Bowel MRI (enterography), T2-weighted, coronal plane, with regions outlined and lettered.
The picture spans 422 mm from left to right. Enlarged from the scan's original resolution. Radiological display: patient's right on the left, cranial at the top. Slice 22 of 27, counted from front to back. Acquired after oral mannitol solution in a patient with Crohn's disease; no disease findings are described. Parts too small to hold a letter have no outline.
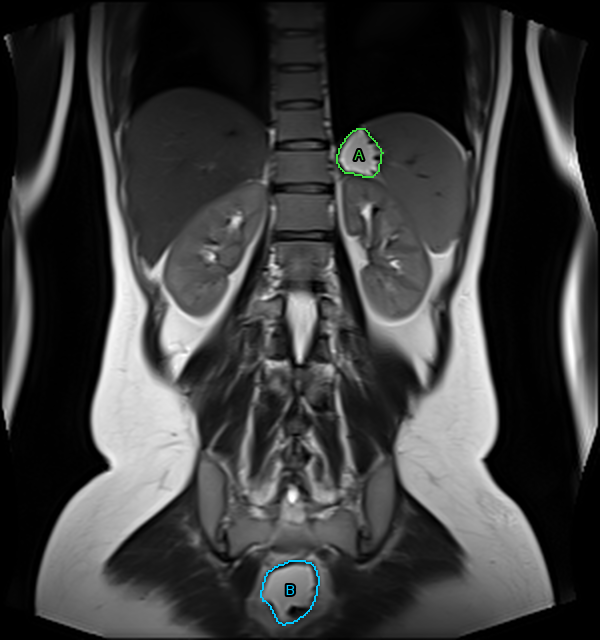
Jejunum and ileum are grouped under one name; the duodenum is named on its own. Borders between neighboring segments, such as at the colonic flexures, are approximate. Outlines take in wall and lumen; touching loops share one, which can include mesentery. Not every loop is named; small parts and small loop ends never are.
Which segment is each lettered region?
A: stomach
B: rectum